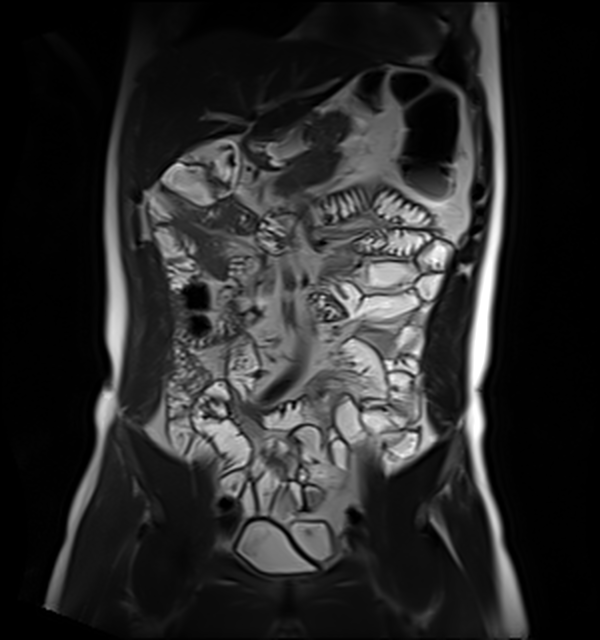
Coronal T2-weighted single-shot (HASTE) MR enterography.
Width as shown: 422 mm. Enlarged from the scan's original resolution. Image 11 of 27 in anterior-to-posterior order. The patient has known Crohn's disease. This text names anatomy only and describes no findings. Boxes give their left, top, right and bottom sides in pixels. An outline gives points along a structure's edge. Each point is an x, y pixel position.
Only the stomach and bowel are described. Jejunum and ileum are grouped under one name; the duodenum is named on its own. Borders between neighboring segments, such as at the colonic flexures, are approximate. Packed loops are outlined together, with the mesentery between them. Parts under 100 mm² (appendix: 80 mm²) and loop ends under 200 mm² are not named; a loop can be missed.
This slice shows the stomach on both sides of the midline, the jejunum/ileum on both sides of the midline, the ascending colon to the right of the midline, the transverse colon on both sides of the midline, the descending colon to the left of the midline and the sigmoid colon.
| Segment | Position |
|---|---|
| stomach | outline (330, 110) (341, 110) (351, 118) (351, 131) (343, 141) (316, 149) (279, 171) (258, 169) (244, 157) (240, 140) (254, 128) (271, 130) (308, 112) (323, 114) |
| jejunum/ileum | outline (380, 182) (423, 204) (435, 216) (435, 227) (455, 248) (443, 287) (423, 326) (425, 345) (421, 354) (421, 371) (415, 378) (421, 390) (419, 419) (403, 431) (372, 431) (363, 443) (349, 450) (349, 471) (342, 471) (330, 463) (330, 450) (324, 443) (319, 417) (312, 415) (305, 420) (307, 423) (296, 423) (293, 429) (270, 431) (244, 413) (239, 423) (251, 440) (256, 456) (264, 449) (268, 438) (285, 436) (299, 446) (297, 459) (307, 464) (305, 469) (309, 472) (309, 479) (301, 484) (301, 507) (305, 511) (300, 509) (293, 523) (280, 525) (269, 515) (265, 519) (246, 517) (240, 504) (220, 491) (216, 468) (209, 463) (188, 463) (176, 455) (164, 431) (174, 322) (162, 260) (148, 225) (146, 204) (152, 198) (159, 198) (168, 212) (179, 214) (207, 208) (235, 196) (244, 206) (263, 216) (274, 208) (299, 210) (318, 196) (343, 190) (352, 184) (375, 186), minus the area inside outline (368, 210) (383, 223) (362, 229) (347, 245) (334, 247) (323, 258) (319, 281) (327, 285) (321, 291) (312, 291) (307, 305) (315, 317) (326, 324) (342, 320) (361, 320) (371, 324) (405, 318) (391, 334) (391, 355) (384, 357) (369, 339) (350, 335) (339, 344) (337, 359) (350, 374) (359, 378) (357, 397) (344, 391) (337, 377) (320, 371) (305, 384) (305, 391) (299, 397) (286, 399) (271, 409) (256, 405) (250, 394) (264, 370) (258, 346) (246, 331) (246, 326) (256, 319) (256, 312) (251, 309) (242, 311) (235, 301) (228, 301) (223, 311) (210, 317) (207, 311) (190, 309) (186, 305) (184, 290) (194, 282) (203, 282) (204, 272) (223, 282) (246, 267) (247, 257) (224, 255) (224, 240) (228, 234) (253, 236) (257, 247) (266, 256) (279, 256) (290, 247) (298, 228) (345, 224), outline (364, 258) (373, 258) (365, 264) (365, 283) (370, 288) (377, 290) (373, 293) (364, 293) (364, 290) (355, 281) (342, 277) (352, 270) (361, 268), outline (188, 316) (205, 316) (209, 320) (211, 331) (205, 337) (190, 335) (186, 321) and outline (220, 344) (225, 344) (227, 348) (223, 377) (214, 377) (202, 365) (200, 352) |
| ascending colon | outline (194, 282) (205, 282) (209, 286) (209, 311) (190, 309) (186, 305) (184, 290); outline (188, 316) (205, 316) (209, 320) (211, 331) (205, 337) (190, 335) (186, 321) |
| transverse colon | box left=158, top=138, right=243, bottom=207; box left=352, top=70, right=385, bottom=113; outline (396, 70) (423, 72) (431, 78) (434, 86) (445, 86) (453, 90) (459, 99) (450, 97) (429, 109) (402, 119) (404, 108) (388, 89) (388, 76) |
| descending colon | box left=382, top=426, right=423, bottom=463; box left=396, top=98, right=459, bottom=201 |
| sigmoid colon | outline (296, 424) (315, 424) (321, 430) (325, 448) (325, 457) (321, 463) (302, 463) (298, 459) (300, 446) (291, 437) (284, 435) (286, 430) (293, 430); box left=286, top=518, right=337, bottom=563; box left=302, top=482, right=327, bottom=511 |